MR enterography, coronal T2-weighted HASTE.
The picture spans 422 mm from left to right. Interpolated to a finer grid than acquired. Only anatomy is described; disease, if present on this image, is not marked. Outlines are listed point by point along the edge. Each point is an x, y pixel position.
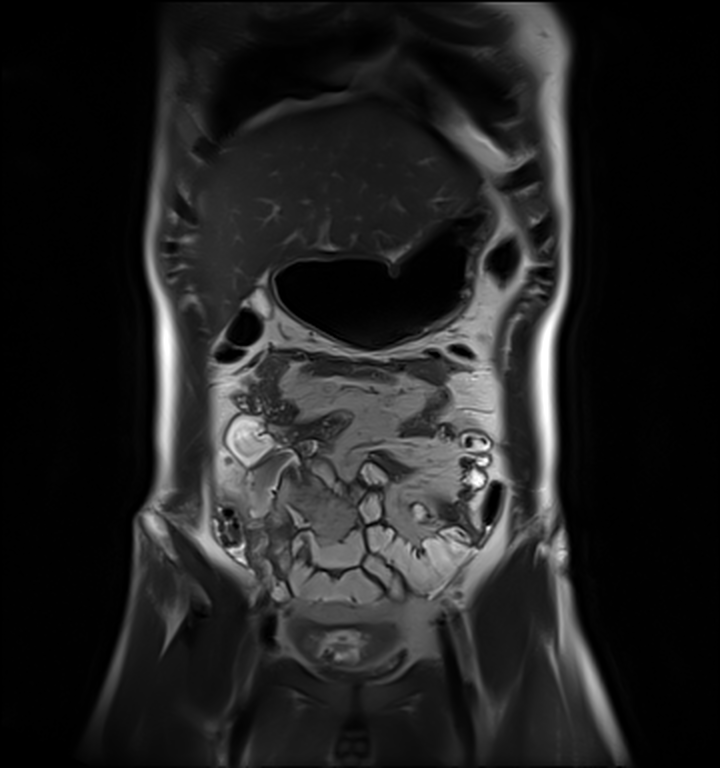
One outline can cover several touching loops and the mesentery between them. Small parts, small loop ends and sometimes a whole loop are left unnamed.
The slice passes through the stomach on both sides, the small intestine (jejunum and ileum) on both sides, the cecum on the right side, the transverse colon on both sides, the descending colon on the left side and the sigmoid colon on the left side.
Stomach: outline 474,198 485,198 491,204 495,227 477,258 469,305 451,323 433,333 389,349 350,349 300,325 268,295 270,272 286,260 310,252 371,254 395,264 436,224.
The small intestine (jejunum and ileum) appears in 3 parts: outline 252,366 251,371 258,378 273,378 285,372 279,380 279,391 299,408 300,420 313,420 332,410 351,412 351,423 325,454 342,480 349,482 362,460 378,448 413,468 409,477 385,488 385,519 404,538 419,542 438,526 461,526 467,530 471,543 481,546 435,599 412,595 405,601 392,601 384,597 365,607 290,599 276,605 256,574 242,565 246,559 246,526 252,525 242,505 244,468 222,445 222,434 236,413 230,394 240,385 240,370, excluding the area inside outline 284,482 289,482 296,490 318,486 327,490 355,510 355,523 337,539 324,539 297,505 286,503 281,509 276,509 278,492; outline 294,618 307,618 318,624 393,622 399,628 399,639 371,663 357,667 320,663 308,659 292,641 288,626; outline 446,386 453,399 443,419 453,422 458,428 477,426 493,438 493,459 487,470 487,485 471,498 469,509 456,501 460,489 458,460 462,455 458,444 437,437 404,439 398,435 398,424 419,412 434,388.
The cecum lies at outline 214,496 229,500 245,522 245,559 241,565 210,535 208,512.
The transverse colon appears in 3 parts: outline 256,288 265,290 271,298 271,315 265,320 263,335 241,361 220,365 214,361 212,352 242,300; outline 454,342 467,344 475,352 477,357 473,363 477,371 475,375 462,371 454,375 445,387 432,387 405,373 400,373 389,385 345,375 306,377 302,375 299,363 273,377 258,377 252,371 266,350 274,346 303,348 346,358 383,360 413,358 426,348 447,352 448,346; outline 508,236 517,240 521,257 515,277 505,287 498,287 484,269 484,258 496,242.
The descending colon lies at outline 492,480 499,480 505,486 503,513 491,537 480,545 472,543 472,530 476,527 480,502.
The sigmoid colon is seen at outline 440,502 455,502 469,510 475,522 471,537 465,527 446,523 445,519 434,515 434,508.